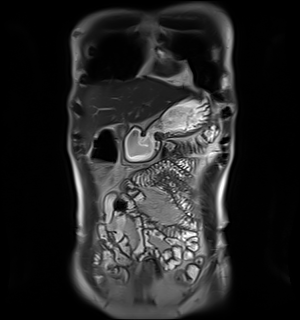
Coronal T2-weighted single-shot (HASTE) MR enterography: 5 slices, ordered from front to back.
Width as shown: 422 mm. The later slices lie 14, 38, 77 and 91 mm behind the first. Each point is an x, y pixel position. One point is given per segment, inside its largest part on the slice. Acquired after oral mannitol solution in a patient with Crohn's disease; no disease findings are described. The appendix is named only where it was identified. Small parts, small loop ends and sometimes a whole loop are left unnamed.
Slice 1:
Stomach (185, 117), small intestine (jejunum and ileum) (188, 234), transverse colon (105, 151), sigmoid colon (188, 276).
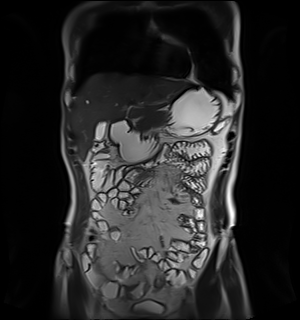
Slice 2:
Stomach (196, 111), small intestine (jejunum and ileum) (200, 215), ascending colon (93, 235), transverse colon (103, 176), sigmoid colon (174, 277).
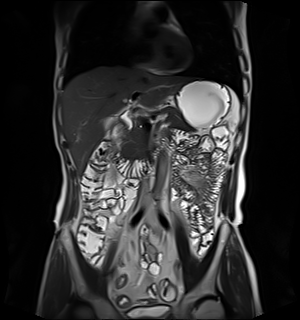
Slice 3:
Stomach (204, 104), duodenum (139, 168), small intestine (jejunum and ileum) (184, 203), cecum (92, 252), ascending colon (92, 182), transverse colon (96, 160), descending colon (221, 141), sigmoid colon (167, 292).
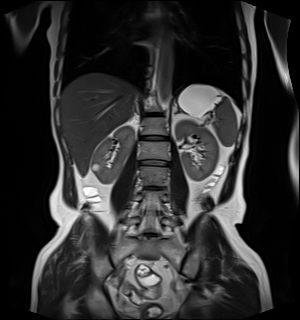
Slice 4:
Stomach (196, 100), small intestine (jejunum and ileum) (130, 291), ascending colon (91, 192), descending colon (214, 177), sigmoid colon (146, 278), rectum (149, 311).
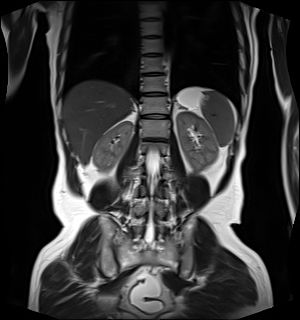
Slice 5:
Stomach (191, 98), sigmoid colon (144, 276), rectum (145, 296).
In order along the tract: stomach (slices 1, 2, 3, 4 and 5); duodenum (slice 3); small intestine (jejunum and ileum) (slices 1, 2, 3 and 4); cecum (slice 3); ascending colon (slices 2, 3 and 4); transverse colon (slices 1, 2 and 3); descending colon (slices 3 and 4); sigmoid colon (slices 1, 2, 3, 4 and 5); rectum (slices 4 and 5).